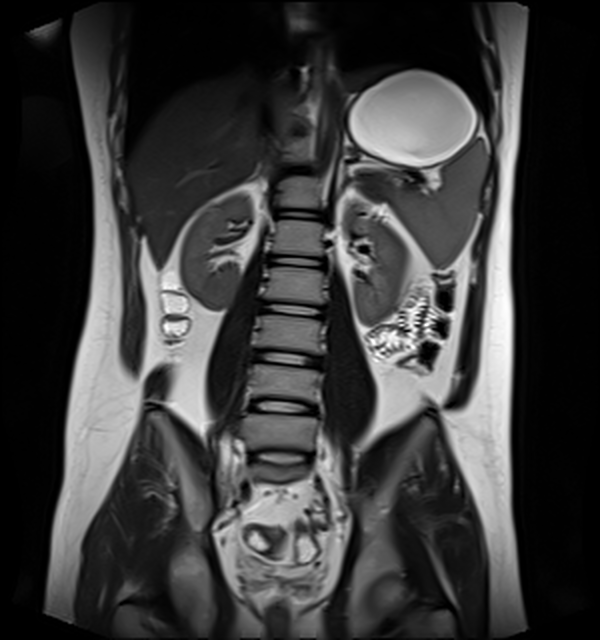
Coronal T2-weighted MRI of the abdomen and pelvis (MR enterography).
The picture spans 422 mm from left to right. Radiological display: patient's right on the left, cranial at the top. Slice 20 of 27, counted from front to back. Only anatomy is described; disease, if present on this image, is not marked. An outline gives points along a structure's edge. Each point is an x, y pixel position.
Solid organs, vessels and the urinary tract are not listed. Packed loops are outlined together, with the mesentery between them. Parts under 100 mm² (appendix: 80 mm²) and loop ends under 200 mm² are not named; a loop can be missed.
This slice shows the stomach on the left side, the small intestine on the left side, the ascending colon on the right side, the descending colon on the left side, the sigmoid colon and the rectum.
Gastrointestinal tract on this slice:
- Stomach: outline 406,68 425,68 455,80 479,110 479,129 475,137 457,155 433,167 386,163 360,151 346,133 344,116 354,96 376,80
- Small intestine: outline 416,288 427,294 429,305 439,314 431,326 431,337 422,339 415,353 376,361 366,345 366,334 380,324 391,322 404,296
- Ascending colon: outline 168,270 177,274 183,291 189,298 191,327 179,341 166,341 160,331 162,312 158,301 158,282 160,276
- Descending colon: outline 424,340 437,342 441,346 433,371 418,375 409,369 400,369 396,362 400,358 415,354; outline 450,272 455,274 455,307 447,314 451,320 447,339 438,339 434,333 434,322 446,314 434,303 436,286 430,274
- Sigmoid colon: outline 246,524 281,526 287,534 281,559 268,559 246,547 242,541 242,528; outline 310,506 319,506 325,510 331,525 327,531 318,531 315,536 321,546 321,553 311,563 298,565 294,561 294,522 305,520 304,510
- Rectum: outline 274,600 285,600 289,608 289,621 279,633 272,631 264,615 266,606